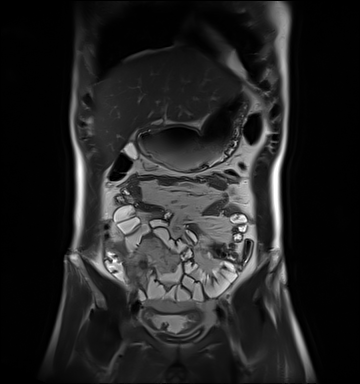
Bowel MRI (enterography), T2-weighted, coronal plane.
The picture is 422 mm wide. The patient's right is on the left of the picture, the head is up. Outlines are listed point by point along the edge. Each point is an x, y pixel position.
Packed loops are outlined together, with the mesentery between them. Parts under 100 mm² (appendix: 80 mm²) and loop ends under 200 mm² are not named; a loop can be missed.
The slice passes through the stomach on both sides of the midline, the small bowel on both sides of the midline, the cecum on the patient's right, the ascending colon on the patient's right, the transverse colon on both sides of the midline, the descending colon on the patient's left and the sigmoid colon on the patient's left.
{"stomach": "outline 238,93 246,95 249,100 249,108 241,123 239,144 234,152 223,162 198,172 183,173 152,161 137,149 134,142 138,131 152,120 162,118 166,125 179,124 199,129 205,120 223,101", "small bowel": "outline 136,183 140,183 144,202 159,205 173,213 167,228 174,239 183,233 187,223 195,223 198,226 201,233 198,236 197,243 192,247 193,259 204,271 209,272 218,267 220,261 227,261 233,265 236,264 236,268 239,272 237,278 217,298 202,302 147,299 141,303 136,299 135,292 137,286 141,287 146,282 145,272 152,268 155,268 160,272 167,272 180,261 177,253 170,251 155,237 144,238 130,256 126,252 124,256 121,256 110,244 111,242 118,243 124,240 122,233 112,220 112,215 116,208 114,196 119,190, excluding the area inside outline 138,212 143,212 147,215 145,221 143,221 141,219 141,218 138,215; outline 146,307 152,307 160,312 167,313 198,308 203,312 204,316 192,329 180,334 171,334 163,330 154,329 143,320 141,315 143,308; outline 223,193 227,193 229,203 236,204 249,218 247,230 243,235 242,240 236,245 236,252 230,251 224,243 228,244 232,240 231,230 233,224 230,222 229,219 223,215 203,216 201,214 206,207 219,199", "cecum": "outline 104,245 113,249 123,258 125,266 124,281 117,279 104,267 102,263 102,248", "ascending colon": "outline 106,221 110,222 108,229 109,240 105,244 103,244 102,226", "transverse colon": "outline 128,142 134,144 138,151 138,157 133,162 132,167 123,179 114,182 110,187 106,187 107,173 117,155; outline 227,169 233,169 236,171 240,175 241,180 237,184 230,185 223,191 211,187 206,183 194,181 183,181 174,185 160,185 154,180 140,180 135,183 131,182 121,189 116,186 119,183 126,181 128,177 134,172 137,172 141,175 153,174 193,177 211,174 215,171 223,174 224,171; outline 256,112 259,112 262,115 263,128 258,142 250,145 246,142 245,138 241,133 241,127 247,117", "descending colon": "outline 245,239 251,239 253,241 253,249 251,257 245,267 241,271 239,271 237,268 238,256 239,258 241,256", "sigmoid colon": "outline 214,242 221,242 230,252 236,253 236,263 233,264 227,260 219,260 213,257 208,248"}